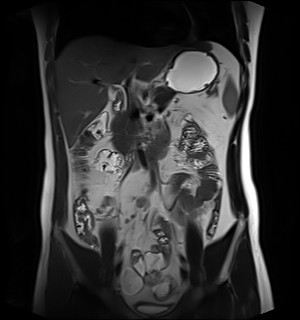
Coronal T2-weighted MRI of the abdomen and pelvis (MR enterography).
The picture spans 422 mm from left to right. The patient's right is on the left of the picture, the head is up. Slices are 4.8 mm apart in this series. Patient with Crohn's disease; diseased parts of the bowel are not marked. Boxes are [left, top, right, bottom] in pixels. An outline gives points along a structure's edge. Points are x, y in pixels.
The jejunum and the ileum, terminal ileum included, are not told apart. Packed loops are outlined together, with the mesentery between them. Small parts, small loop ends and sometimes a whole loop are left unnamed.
{"stomach": "box [163, 49, 219, 93]", "duodenum": "box [112, 97, 123, 113]; box [123, 150, 137, 164]", "small intestine (jejunum and ileum)": "outline 88,209 92,213 94,220 94,226 91,230 91,232 90,230 87,229 83,215 83,213; box [92, 149, 127, 178]; box [96, 195, 114, 214]; outline 159,217 162,217 170,225 169,241 171,245 171,254 168,265 159,272 160,282 151,285 144,284 138,293 129,295 124,292 121,286 121,273 124,268 131,265 130,254 133,249 138,249 143,254 150,249 152,245 157,243 157,237 152,230 159,227 157,223; outline 193,121 205,133 207,142 213,149 214,162 218,168 221,181 210,200 206,201 201,207 187,211 176,204 171,208 176,195 172,191 170,178 175,173 183,172 189,174 191,176 190,178 185,181 182,185 190,189 192,195 195,194 196,189 200,184 200,177 197,171 186,161 185,155 181,153 177,148 182,129 188,123", "cecum": "outline 74,213 78,213 83,216 86,229 90,231 97,239 98,245 96,247 91,248 87,243 80,239 77,235 73,222", "ascending colon": "outline 104,111 107,113 106,131 99,139 94,142 83,157 86,160 88,171 84,177 81,177 72,168 73,159 70,150 75,144 78,136 99,114; box [73, 187, 87, 214]", "descending colon": "box [207, 84, 217, 96]; outline 221,187 222,191 218,220 215,231 210,232 207,230 207,228 210,223 212,210 215,204 214,199 218,194 219,189", "sigmoid colon": "box [150, 277, 174, 300]"}